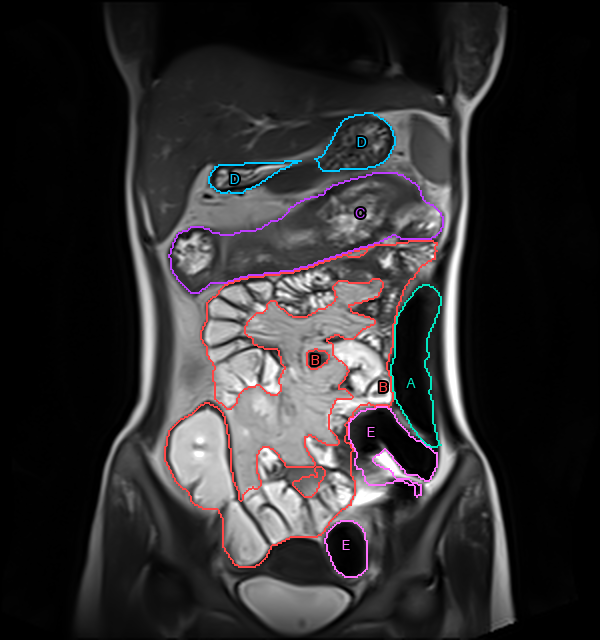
Coronal T2-weighted MRI of the abdomen and pelvis (MR enterography), with lettered outlines.
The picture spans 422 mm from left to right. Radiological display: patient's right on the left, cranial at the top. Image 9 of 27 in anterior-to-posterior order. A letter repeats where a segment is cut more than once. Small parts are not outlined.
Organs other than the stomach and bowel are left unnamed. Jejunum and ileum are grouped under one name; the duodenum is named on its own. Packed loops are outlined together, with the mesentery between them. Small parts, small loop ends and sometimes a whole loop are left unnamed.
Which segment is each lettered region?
A: descending colon
B: small bowel
C: transverse colon
D: stomach
E: sigmoid colon